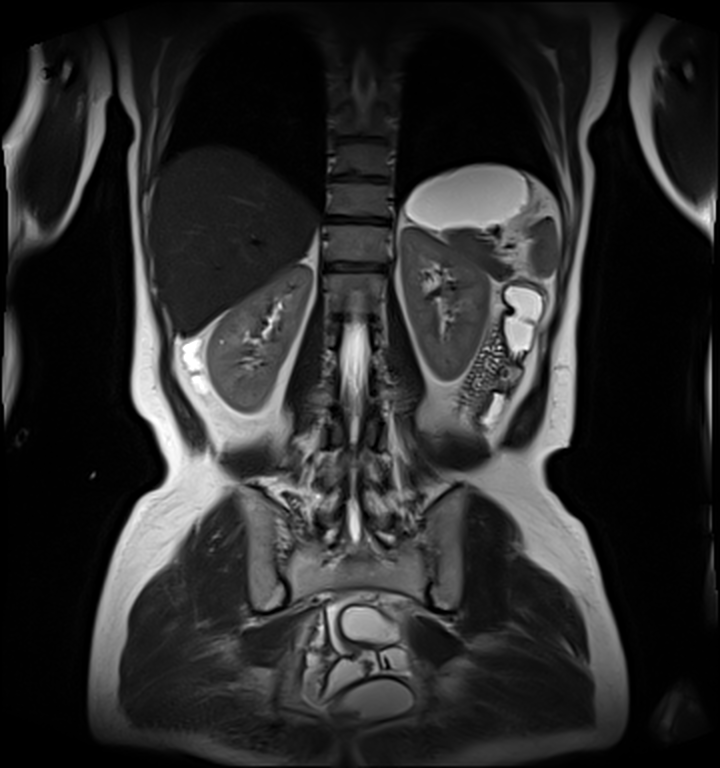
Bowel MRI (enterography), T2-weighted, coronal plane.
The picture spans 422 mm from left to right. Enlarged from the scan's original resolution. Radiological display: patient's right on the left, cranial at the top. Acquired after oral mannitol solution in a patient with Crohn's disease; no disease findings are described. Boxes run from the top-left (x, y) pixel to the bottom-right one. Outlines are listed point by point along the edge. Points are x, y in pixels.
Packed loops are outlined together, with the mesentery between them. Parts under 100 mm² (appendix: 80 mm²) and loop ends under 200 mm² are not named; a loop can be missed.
This slice shows the stomach on the left side, the small intestine (jejunum and ileum) on both sides, the ascending colon on the right side, the descending colon on the left side, the sigmoid colon and the rectum.
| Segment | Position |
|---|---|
| stomach | box (402, 162) to (535, 233) |
| small intestine (jejunum and ileum) | outline 328,598 337,602 337,629 344,640 364,648 392,644 405,648 411,687 393,675 372,675 346,683 323,709 316,709 302,697 302,652 318,613 316,604 323,604; outline 490,324 499,328 505,342 505,361 497,370 497,385 474,401 471,413 460,419 456,413 456,398 482,353 482,346 490,335 |
| ascending colon | outline 214,324 215,327 209,332 199,350 199,367 209,391 198,391 192,383 188,368 182,365 180,354 186,340 191,342 |
| descending colon | outline 512,278 525,278 545,288 547,307 543,319 533,328 529,355 521,358 523,371 501,421 489,433 480,435 470,427 468,418 498,385 498,370 506,361 506,342 500,333 500,290 |
| sigmoid colon | box (338, 604) to (401, 647) |
| rectum | box (328, 676) to (415, 727) |